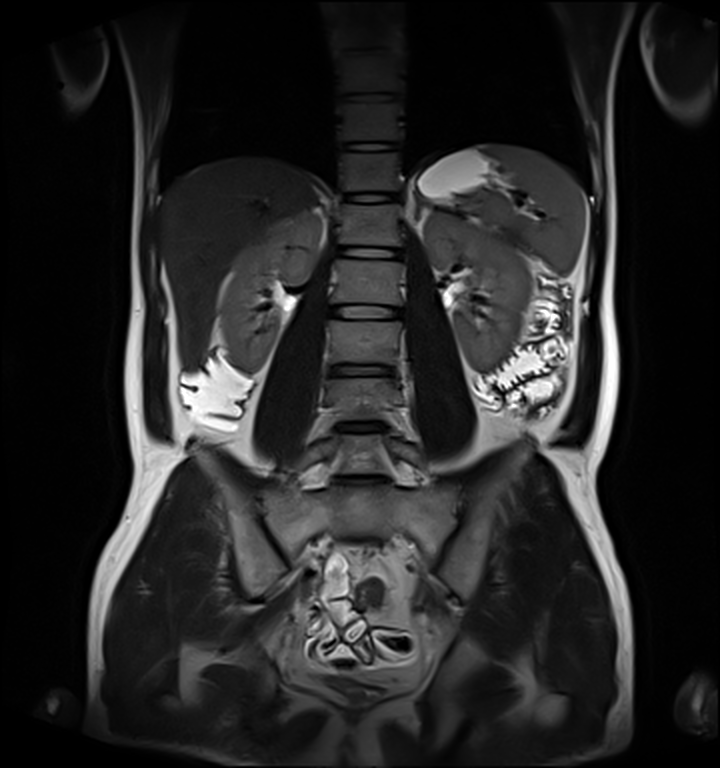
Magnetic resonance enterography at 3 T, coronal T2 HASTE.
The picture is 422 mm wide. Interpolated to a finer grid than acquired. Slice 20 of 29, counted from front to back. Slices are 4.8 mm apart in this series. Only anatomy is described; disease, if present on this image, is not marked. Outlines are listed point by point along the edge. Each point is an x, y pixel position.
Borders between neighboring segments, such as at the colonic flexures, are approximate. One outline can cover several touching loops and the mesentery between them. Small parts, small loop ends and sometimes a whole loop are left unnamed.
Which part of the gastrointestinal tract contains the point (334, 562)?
Small intestine.
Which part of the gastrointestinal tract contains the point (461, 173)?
Stomach.
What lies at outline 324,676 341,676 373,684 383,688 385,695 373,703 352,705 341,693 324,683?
Rectum.
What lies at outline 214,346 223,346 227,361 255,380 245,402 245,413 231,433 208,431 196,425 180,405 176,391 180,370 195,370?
Ascending colon.
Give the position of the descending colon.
Outline 562,366 567,368 567,385 559,405 543,419 524,421 522,414 530,406 549,400 558,389 558,368; outline 540,264 549,268 573,288 571,339 566,339 562,333 564,310 560,302 553,295 538,291 536,272.
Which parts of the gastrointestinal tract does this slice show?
This slice shows the stomach on the left side, the small intestine on both sides, the ascending colon on the right side, the descending colon on the left side and the rectum.